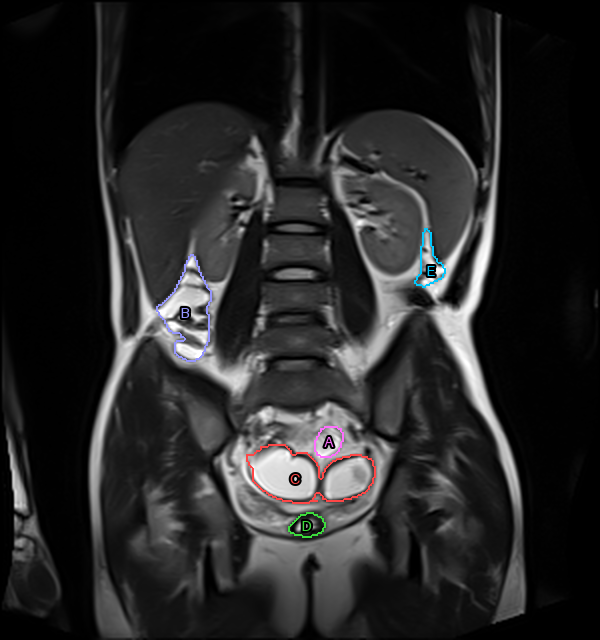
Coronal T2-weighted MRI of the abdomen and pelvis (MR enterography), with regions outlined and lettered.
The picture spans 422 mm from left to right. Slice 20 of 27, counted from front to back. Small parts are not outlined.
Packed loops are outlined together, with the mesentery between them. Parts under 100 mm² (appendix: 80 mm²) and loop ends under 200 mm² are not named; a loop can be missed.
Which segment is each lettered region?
A: small bowel
B: ascending colon
C: sigmoid colon
D: rectum
E: descending colon